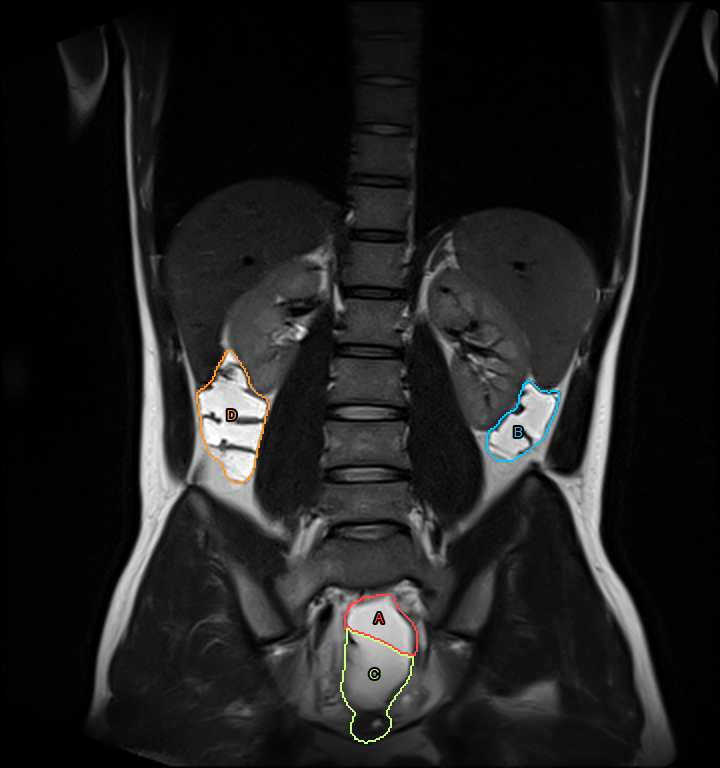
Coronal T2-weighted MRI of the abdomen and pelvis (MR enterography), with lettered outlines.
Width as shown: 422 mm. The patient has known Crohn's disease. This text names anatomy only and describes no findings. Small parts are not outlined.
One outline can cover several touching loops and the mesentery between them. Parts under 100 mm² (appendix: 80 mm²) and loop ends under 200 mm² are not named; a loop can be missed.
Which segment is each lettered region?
A: sigmoid colon
B: descending colon
C: rectum
D: ascending colon